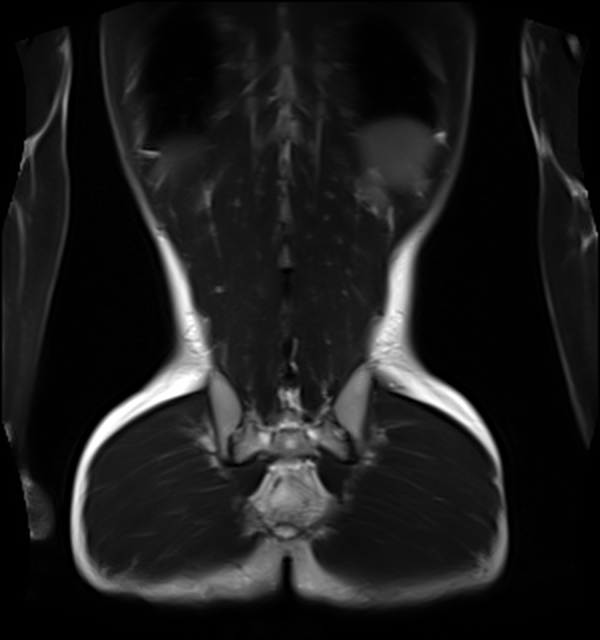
MR enterography, coronal T2-weighted HASTE.
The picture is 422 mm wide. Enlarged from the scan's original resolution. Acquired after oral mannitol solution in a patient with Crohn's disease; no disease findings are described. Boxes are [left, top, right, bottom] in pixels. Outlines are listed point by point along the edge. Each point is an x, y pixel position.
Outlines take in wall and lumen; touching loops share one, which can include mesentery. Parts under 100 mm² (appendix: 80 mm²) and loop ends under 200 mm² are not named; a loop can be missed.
The rectum is seen at box [270, 476, 311, 511].